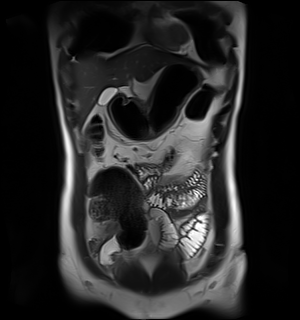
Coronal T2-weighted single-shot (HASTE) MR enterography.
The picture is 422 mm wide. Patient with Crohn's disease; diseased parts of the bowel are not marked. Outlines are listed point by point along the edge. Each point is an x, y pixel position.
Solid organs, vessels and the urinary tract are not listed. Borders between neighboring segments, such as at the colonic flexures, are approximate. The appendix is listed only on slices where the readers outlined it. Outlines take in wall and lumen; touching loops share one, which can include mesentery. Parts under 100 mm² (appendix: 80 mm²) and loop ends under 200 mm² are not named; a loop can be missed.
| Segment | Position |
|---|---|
| stomach | outline 175,62 183,62 194,66 202,74 203,79 200,85 188,96 182,105 174,123 157,137 146,141 134,140 124,136 115,127 108,115 107,105 110,100 117,93 123,93 128,97 137,98 145,102 161,72 168,65 |
| small bowel | outline 111,167 119,167 123,169 125,172 130,174 140,182 146,182 150,178 160,175 179,175 187,177 196,167 201,169 207,178 206,206 210,218 206,239 194,256 186,260 181,260 172,252 144,252 144,248 149,242 156,246 160,238 159,224 153,219 149,219 149,206 144,199 144,212 148,221 148,230 144,241 134,248 119,248 125,263 118,269 113,270 111,268 106,268 98,262 98,259 93,255 90,249 89,240 91,238 97,238 103,241 108,234 105,231 104,225 93,220 89,215 90,201 92,199 96,199 99,196 88,195 86,188 96,173 105,171, minus the area inside outline 188,215 190,215 190,216 187,219 183,221 178,226 178,227 177,227 174,222 174,220 177,220 178,219 184,218 |
| transverse colon | outline 94,115 99,115 106,129 106,135 103,140 104,153 102,156 104,161 101,164 98,163 92,155 90,144 83,135 85,125; outline 169,148 171,148 174,152 174,163 168,171 164,173 166,175 160,174 150,177 146,181 140,181 138,180 134,172 128,168 130,164 135,165 136,163 159,164 165,158 167,150; outline 205,83 220,90 221,92 213,98 207,114 202,120 191,120 185,116 184,109 191,97 |